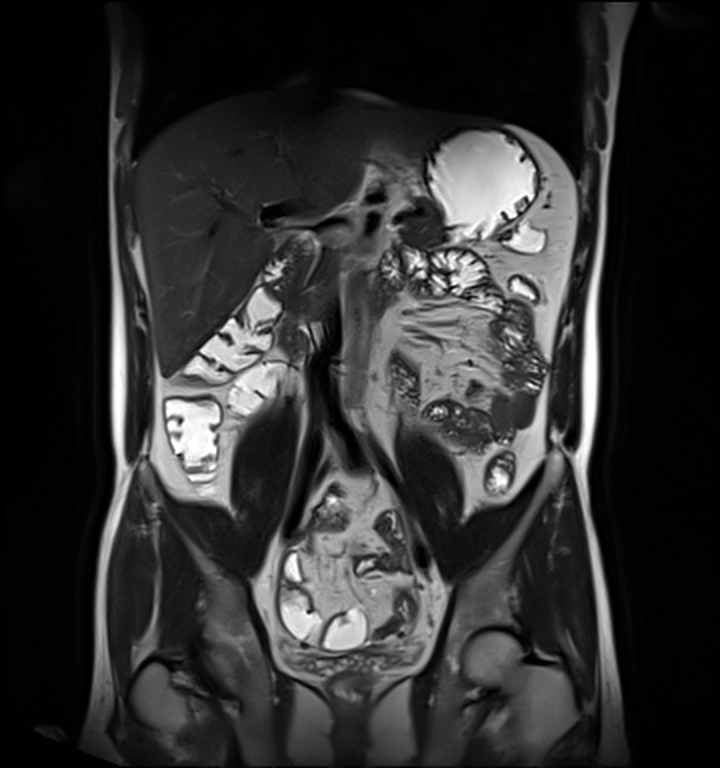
MR enterography, coronal T2-weighted HASTE.
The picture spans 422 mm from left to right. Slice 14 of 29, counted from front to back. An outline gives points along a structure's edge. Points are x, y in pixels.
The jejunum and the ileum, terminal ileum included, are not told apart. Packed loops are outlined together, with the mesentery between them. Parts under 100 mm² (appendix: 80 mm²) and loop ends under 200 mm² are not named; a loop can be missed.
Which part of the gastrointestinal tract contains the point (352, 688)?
Rectum.
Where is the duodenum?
Outline (298, 228) (311, 230) (321, 249) (313, 261) (308, 263) (298, 259) (295, 262) (282, 303) (258, 285) (260, 272) (266, 260); outline (282, 318) (313, 318) (323, 326) (319, 347) (301, 369) (288, 361) (288, 354) (278, 343) (278, 326); outline (398, 244) (417, 248) (417, 253) (407, 264) (403, 287) (385, 309) (376, 313) (370, 305) (370, 282) (380, 256).
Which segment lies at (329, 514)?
Sigmoid colon.
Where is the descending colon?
Outline (502, 452) (515, 454) (515, 479) (505, 493) (492, 495) (484, 491) (482, 485) (484, 466) (492, 456).
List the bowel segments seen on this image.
This slice shows the stomach to the left of the midline, the duodenum on both sides of the midline, the jejunum/ileum on both sides of the midline, the ascending colon to the right of the midline, the transverse colon on both sides of the midline, the descending colon to the left of the midline, the sigmoid colon and the rectum.